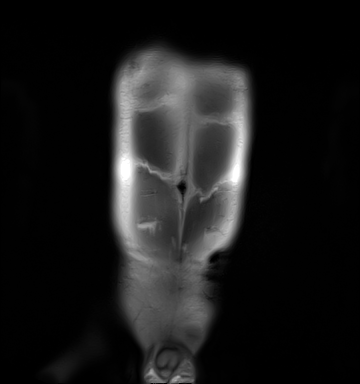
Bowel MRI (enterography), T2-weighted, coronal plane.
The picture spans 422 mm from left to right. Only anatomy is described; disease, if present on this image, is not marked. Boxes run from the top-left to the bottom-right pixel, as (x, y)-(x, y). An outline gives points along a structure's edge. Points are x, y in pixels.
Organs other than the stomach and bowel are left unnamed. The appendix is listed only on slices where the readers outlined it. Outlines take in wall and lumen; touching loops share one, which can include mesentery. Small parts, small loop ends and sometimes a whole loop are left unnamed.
This image shows no part of the stomach, small intestine, colon or rectum.